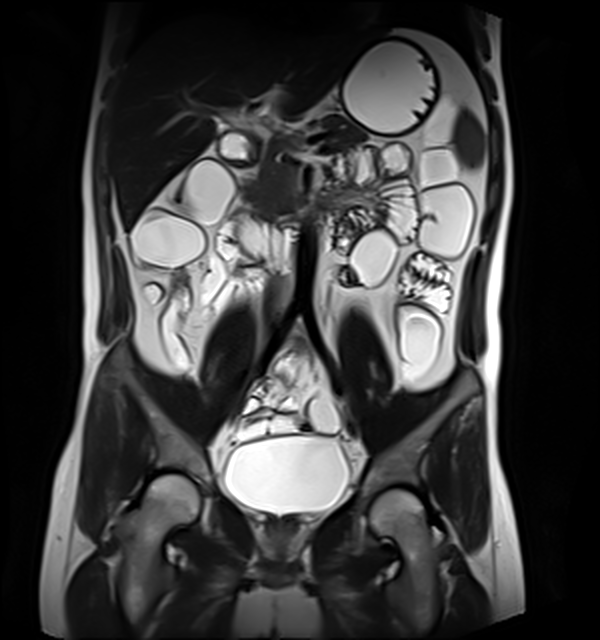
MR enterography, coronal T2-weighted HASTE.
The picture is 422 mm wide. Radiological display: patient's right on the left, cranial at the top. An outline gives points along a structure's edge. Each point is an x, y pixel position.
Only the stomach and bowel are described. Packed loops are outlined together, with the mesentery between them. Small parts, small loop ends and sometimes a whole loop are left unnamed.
This slice shows the stomach on both sides of the midline, the duodenum on both sides of the midline, the small bowel on both sides of the midline, the cecum to the right of the midline, the ascending colon to the right of the midline, the descending colon to the left of the midline and the sigmoid colon.
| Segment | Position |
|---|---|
| stomach | outline (228, 128) (249, 128) (261, 136) (263, 147) (257, 165) (249, 169) (238, 169) (226, 165) (216, 157) (216, 138); outline (384, 36) (405, 36) (423, 46) (435, 60) (441, 78) (441, 93) (433, 109) (413, 133) (403, 137) (368, 133) (348, 119) (338, 99) (338, 86) (346, 68) (360, 52) |
| duodenum | outline (236, 206) (272, 222) (280, 214) (299, 220) (301, 233) (295, 246) (297, 265) (291, 275) (277, 279) (268, 277) (238, 249) (230, 225) (230, 212); outline (316, 204) (335, 208) (339, 214) (335, 245) (325, 253) (318, 249) (320, 234) (316, 231) (318, 224) (312, 211); outline (362, 142) (375, 144) (379, 148) (379, 175) (363, 185) (332, 179) (332, 156) |
| small bowel | outline (180, 268) (191, 276) (193, 282) (193, 309) (181, 328) (183, 343) (191, 350) (193, 362) (193, 367) (185, 373) (178, 371) (168, 359) (160, 333) (160, 312) (172, 285) (170, 276); outline (228, 218) (237, 251) (265, 274) (267, 283) (257, 295) (238, 299) (229, 313) (216, 315) (202, 311) (198, 292) (204, 264) (212, 253) (214, 230); outline (290, 344) (299, 352) (297, 387) (288, 391) (284, 380) (276, 377) (263, 396) (263, 405) (271, 408) (288, 394) (299, 396) (303, 402) (301, 415) (304, 422) (311, 424) (311, 433) (276, 433) (258, 437) (249, 443) (230, 441) (228, 434) (236, 427) (236, 414) (244, 403) (244, 394) (252, 378) (271, 374) (276, 360); outline (392, 140) (405, 142) (413, 150) (411, 171) (419, 182) (415, 239) (402, 245) (394, 239) (389, 227) (372, 227) (342, 255) (336, 247) (340, 214) (335, 207) (316, 203) (318, 192) (332, 180) (353, 182) (356, 186) (375, 182) (380, 175) (380, 148); outline (420, 250) (443, 260) (451, 270) (453, 311) (444, 313) (443, 319) (433, 309) (416, 303) (411, 295) (398, 293) (400, 262) (410, 254) (417, 256) |
| cecum | outline (144, 282) (159, 282) (165, 290) (165, 297) (157, 305) (152, 305) (150, 298) (142, 295) |
| ascending colon | outline (204, 154) (213, 154) (220, 164) (231, 168) (239, 186) (227, 213) (213, 225) (201, 226) (207, 232) (205, 251) (177, 271) (148, 271) (136, 267) (126, 245) (136, 214) (146, 206) (161, 206) (177, 214) (178, 210) (172, 205) (174, 190) (192, 162) (203, 158) |
| descending colon | outline (444, 92) (455, 100) (451, 149) (459, 168) (459, 183) (471, 190) (477, 214) (469, 245) (457, 261) (449, 263) (420, 249) (414, 237) (420, 199) (420, 182) (414, 174) (422, 149) (416, 141) (416, 132) |
| sigmoid colon | outline (316, 392) (327, 392) (331, 396) (345, 422) (337, 435) (314, 435) (312, 424) (304, 421) (304, 404); outline (382, 226) (391, 230) (393, 239) (401, 244) (403, 254) (389, 279) (375, 287) (366, 285) (359, 291) (342, 287) (336, 281) (336, 272) (346, 263) (348, 248) (364, 232); outline (394, 302) (408, 306) (414, 302) (421, 304) (433, 310) (443, 326) (443, 343) (437, 361) (423, 381) (404, 383) (396, 353) (394, 326) (390, 321) |